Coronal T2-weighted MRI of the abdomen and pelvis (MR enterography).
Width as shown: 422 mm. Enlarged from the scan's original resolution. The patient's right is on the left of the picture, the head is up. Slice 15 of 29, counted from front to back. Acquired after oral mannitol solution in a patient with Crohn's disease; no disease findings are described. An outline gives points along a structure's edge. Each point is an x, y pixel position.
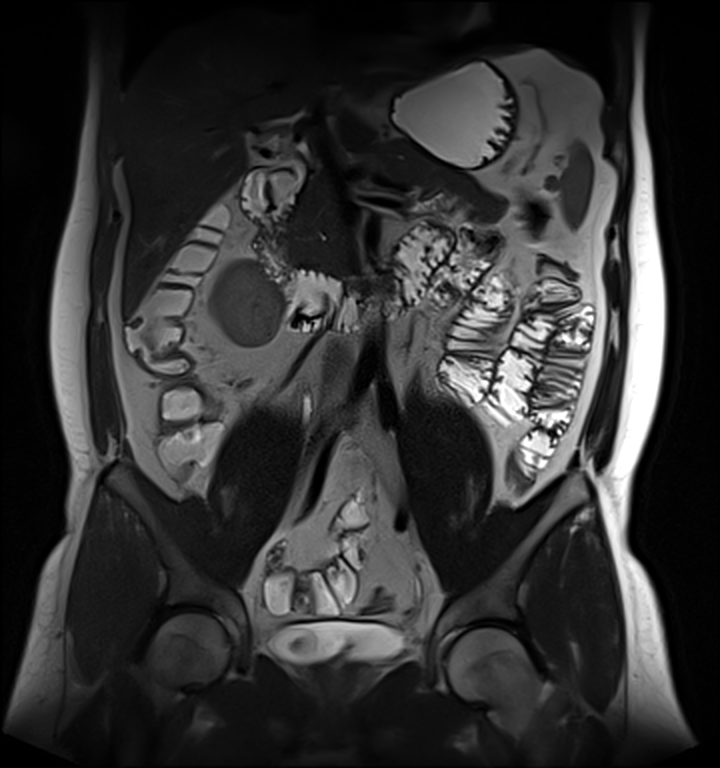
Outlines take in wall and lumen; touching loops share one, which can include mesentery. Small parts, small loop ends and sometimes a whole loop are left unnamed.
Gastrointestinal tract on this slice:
- Stomach: outline 470,58 493,62 509,78 519,98 519,121 513,141 497,161 475,171 464,171 442,163 394,129 388,119 388,106 390,98 412,80
- Duodenum: outline 292,150 303,152 311,171 289,218 289,257 294,264 323,270 352,284 381,286 388,279 390,250 414,223 410,213 412,194 422,188 441,188 455,196 459,206 455,241 433,270 419,301 408,305 395,319 353,333 327,327 292,329 294,312 282,290 262,273 250,249 254,226 242,215 236,201 246,170 271,164
- Small intestine (jejunum and ileum): outline 358,490 363,490 367,498 371,525 355,601 335,619 270,615 262,605 268,550 276,542 283,542 283,559 288,566 300,572 321,566 336,549 328,535 328,524 338,506; outline 452,192 464,200 493,194 507,202 497,224 505,236 497,265 509,276 516,300 538,277 536,264 545,262 577,280 585,299 595,308 595,329 573,419 551,461 537,473 520,465 516,451 528,429 527,421 500,425 479,405 466,405 455,397 442,395 432,385 436,364 444,353 446,326 456,308 438,309 422,300 434,270 456,241 460,206, minus the area inside outline 508,326 509,326 509,331 507,332 507,337 505,338 505,341 501,345 498,345 498,342 496,341 496,338
- Cecum: outline 216,416 221,416 223,422 223,447 219,455 205,467 196,465 187,481 172,481 170,472 156,455 160,426 185,426
- Ascending colon: outline 218,200 229,206 231,223 185,318 183,349 197,362 191,372 195,385 219,400 221,415 185,425 162,425 158,421 158,398 168,384 142,367 124,343 122,332 152,280
- Descending colon: outline 522,194 539,196 549,204 551,219 539,239 532,239 518,219 518,202
- Sigmoid colon: outline 376,586 383,586 393,594 393,611 381,615 358,615 358,610 370,603